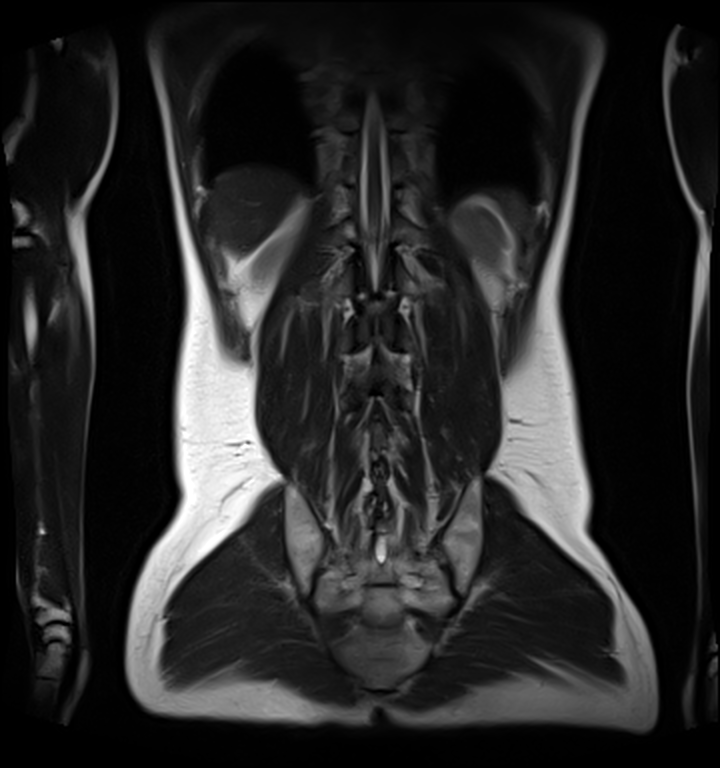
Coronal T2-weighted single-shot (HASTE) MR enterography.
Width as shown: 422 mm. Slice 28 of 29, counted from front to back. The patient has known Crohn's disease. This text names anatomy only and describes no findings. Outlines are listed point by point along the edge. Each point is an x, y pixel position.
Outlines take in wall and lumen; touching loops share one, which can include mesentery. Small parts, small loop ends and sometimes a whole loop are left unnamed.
This image shows no part of the stomach, small intestine, colon or rectum.